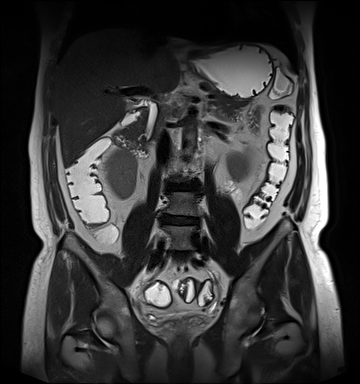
Magnetic resonance enterography at 3 T, coronal T2 HASTE.
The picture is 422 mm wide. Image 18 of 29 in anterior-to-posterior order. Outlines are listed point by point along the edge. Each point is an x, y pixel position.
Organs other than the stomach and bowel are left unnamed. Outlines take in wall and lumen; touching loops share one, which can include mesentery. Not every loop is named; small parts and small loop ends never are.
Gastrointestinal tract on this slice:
- Stomach: outline 242,43 261,46 270,54 273,63 273,75 268,86 263,92 251,99 231,99 203,78 195,74 188,66 191,50 203,51
- Duodenum: outline 115,130 120,130 132,140 140,142 149,153 149,157 147,159 141,159 136,155 132,154 128,149 123,149 119,146 116,146 113,143 112,138 112,134; outline 135,108 140,113 139,117 125,126 120,126 119,122 122,116 128,110
- Small intestine: outline 217,109 219,109 223,113 225,113 231,117 234,116 234,111 236,109 242,110 242,119 236,122 232,122 227,120 222,120 218,116 214,117 211,112 215,111; outline 226,180 231,180 234,185 240,190 241,198 239,200 236,201 222,184 222,182; outline 257,105 260,107 260,116 258,122 258,135 255,136 247,124 246,116
- Cecum: outline 106,221 114,223 119,230 117,240 110,245 102,244 96,240 89,230 93,225
- Ascending colon: outline 83,152 88,155 102,155 96,169 96,174 102,183 108,207 111,211 109,220 93,224 86,229 71,204 64,174 66,166 71,164
- Transverse colon: outline 106,136 111,137 111,145 104,154 88,154 84,152 93,141; outline 278,64 288,76 292,78 294,89 291,94 279,101 273,101 269,98 268,92 273,82 275,68
- Descending colon: outline 278,104 289,105 295,117 291,127 289,164 280,191 271,205 269,213 263,218 250,218 242,213 242,209 266,175 269,162 269,156 266,152 267,132 270,126 268,121 269,112 272,106
- Sigmoid colon: outline 155,279 165,282 171,292 172,302 168,308 157,308 150,305 145,302 142,296 144,288; outline 184,277 195,277 201,281 210,277 213,282 214,297 208,306 202,307 195,299 190,303 182,301 179,294 173,289 172,284 173,280; outline 243,214 250,219 263,219 267,216 267,218 258,228 250,231 243,225
- Rectum: outline 179,326 184,328 187,332 189,339 187,343 184,341 177,342 175,344 173,343 173,341 175,339 175,334 177,332 177,328